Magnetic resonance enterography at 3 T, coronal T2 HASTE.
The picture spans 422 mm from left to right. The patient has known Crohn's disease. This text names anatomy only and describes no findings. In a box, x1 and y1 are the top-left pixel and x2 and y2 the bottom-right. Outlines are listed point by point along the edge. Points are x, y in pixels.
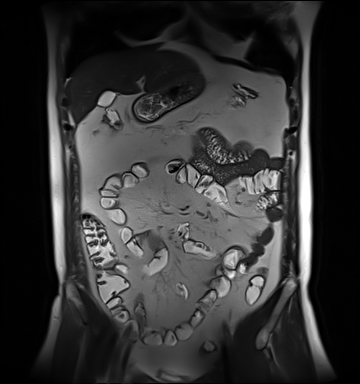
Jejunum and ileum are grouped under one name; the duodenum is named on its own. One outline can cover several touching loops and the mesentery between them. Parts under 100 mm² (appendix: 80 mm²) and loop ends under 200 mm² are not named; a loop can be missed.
The stomach occupies outline 195,74 201,74 206,82 203,91 197,97 169,111 154,122 141,123 135,119 131,111 131,105 138,96 180,82.
The small intestine (jejunum and ileum) lies in 3 separate regions: outline 137,162 144,162 149,173 134,186 122,188 119,192 118,202 126,214 125,226 131,228 134,234 146,230 151,231 164,242 168,249 167,264 152,275 147,275 143,272 143,266 148,263 154,255 154,251 148,243 144,241 141,244 142,256 138,257 133,254 120,238 120,229 122,227 114,223 108,216 107,211 99,204 100,196 98,190 105,179 112,174 120,174 127,171 132,164; outline 202,127 215,129 231,146 239,141 246,141 254,149 261,148 267,152 270,157 278,157 282,160 282,216 271,224 274,234 264,247 263,254 245,273 238,273 234,277 228,293 218,298 205,312 202,321 193,330 189,338 179,341 174,346 163,344 158,346 147,345 133,332 128,324 121,323 114,318 105,303 115,296 121,297 124,306 133,316 135,300 140,294 143,298 146,324 150,329 156,331 173,329 191,316 197,306 197,301 209,289 208,282 214,276 214,269 220,262 220,259 209,259 198,253 185,252 182,248 181,237 177,231 179,224 188,222 189,236 193,240 203,242 220,254 233,245 241,246 250,252 251,244 255,240 255,237 270,223 265,212 256,206 258,196 244,191 237,179 232,180 225,186 228,200 224,206 220,206 196,192 188,184 178,183 173,173 165,171 164,166 170,160 181,158 186,162 191,158 193,155 192,139; box x1=174 y1=282 x2=188 y2=299.
The cecum is seen at outline 100,261 110,261 111,268 125,279 125,284 128,287 104,303 98,296 95,283 96,270 94,265.
Ascending colon: box x1=80 y1=213 x2=114 y2=265.
The transverse colon appears in 2 parts: box x1=101 y1=109 x2=123 y2=131; box x1=228 y1=83 x2=258 y2=106.
The descending colon occupies outline 260,267 266,267 268,269 265,284 258,299 253,304 249,305 244,298 244,294 246,292 245,289 249,279 257,273 257,270.
The sigmoid colon lies at box x1=200 y1=341 x2=215 y2=352.